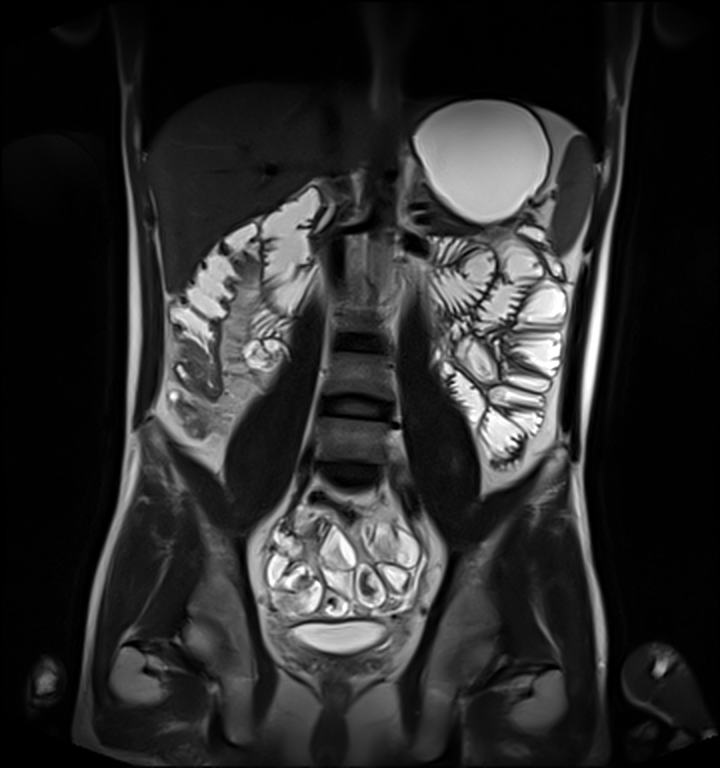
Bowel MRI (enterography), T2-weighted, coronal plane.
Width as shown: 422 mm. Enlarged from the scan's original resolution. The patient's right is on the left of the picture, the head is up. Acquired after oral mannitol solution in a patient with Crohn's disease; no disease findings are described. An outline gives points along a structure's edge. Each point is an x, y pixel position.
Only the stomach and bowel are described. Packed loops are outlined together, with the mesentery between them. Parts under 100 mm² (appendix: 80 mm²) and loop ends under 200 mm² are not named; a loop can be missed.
This slice shows the stomach to the left of the midline, the duodenum, the small intestine on both sides of the midline, the cecum to the right of the midline, the ascending colon to the right of the midline, the transverse colon to the left of the midline, the descending colon to the left of the midline and the sigmoid colon.
The stomach occupies outline 470,96 501,96 529,106 541,118 551,142 553,155 545,185 515,219 503,225 478,227 450,215 430,195 410,149 410,134 422,116 450,100.
Duodenum: outline 310,184 321,190 327,206 313,230 313,249 321,266 319,281 295,317 282,317 266,305 260,291 256,222.
The small intestine lies in 3 separate regions: outline 262,306 289,324 289,329 285,336 287,355 273,371 258,375 244,363 242,346 252,333 252,314; outline 318,516 339,526 364,562 369,562 370,556 362,543 362,530 382,522 403,522 419,538 427,556 409,603 397,609 378,609 341,619 317,613 301,617 278,613 270,603 264,579 270,530 280,520 291,522 303,536 305,561 317,570 318,548 308,532; outline 452,236 479,240 494,248 508,242 529,246 543,271 565,292 567,313 561,326 561,365 545,396 543,423 519,451 503,459 496,457 491,463 482,457 488,448 480,434 450,397 434,365 438,324 426,284 432,267 432,246 435,257 443,262 456,243.
The cecum occupies outline 170,388 177,388 207,416 211,431 203,439 190,437 176,414 164,403 164,394.
Ascending colon: outline 248,222 255,222 257,257 252,259 247,253 240,253 235,262 239,281 229,304 229,315 221,324 219,342 225,395 217,403 206,403 174,377 172,368 180,359 180,344 168,321 168,304 186,287 208,250.
The transverse colon is seen at outline 522,224 541,226 545,232 545,243 528,241 523,235 516,233 516,228.
The descending colon is seen at outline 544,250 555,254 561,260 567,276 565,285 554,281 546,271 540,259.
The sigmoid colon lies at outline 314,488 321,488 336,500 353,506 357,512 355,525 346,527 336,510 325,503 315,507 308,505 306,496.